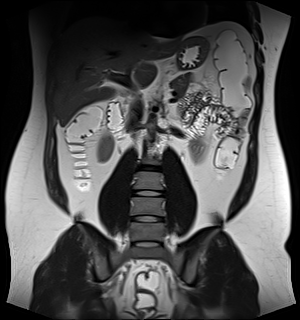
Bowel MRI (enterography), T2-weighted, coronal plane.
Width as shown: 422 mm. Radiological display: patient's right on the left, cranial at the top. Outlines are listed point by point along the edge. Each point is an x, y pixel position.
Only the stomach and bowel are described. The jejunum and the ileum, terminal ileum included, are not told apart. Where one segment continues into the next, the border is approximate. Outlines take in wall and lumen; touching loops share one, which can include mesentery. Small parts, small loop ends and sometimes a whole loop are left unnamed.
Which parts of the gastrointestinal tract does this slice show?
Seen on this image: the stomach to the left of the midline, the duodenum to the right of the midline, the small intestine to the left of the midline, the ascending colon to the right of the midline, the transverse colon to the left of the midline, the descending colon to the left of the midline, the sigmoid colon and the rectum.
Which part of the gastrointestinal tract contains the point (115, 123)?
Duodenum.
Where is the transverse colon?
Outline 224,29 232,29 236,33 244,48 245,56 243,56 237,50 231,48 228,45 221,47 215,46 215,39 217,35.
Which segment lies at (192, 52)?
Stomach.
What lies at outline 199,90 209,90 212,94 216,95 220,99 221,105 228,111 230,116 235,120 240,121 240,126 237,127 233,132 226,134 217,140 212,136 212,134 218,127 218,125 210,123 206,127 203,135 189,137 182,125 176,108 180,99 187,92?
Small intestine.
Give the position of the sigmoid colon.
Outline 149,269 156,270 160,275 159,286 154,291 151,291 147,288 148,283 144,277 136,276 134,279 137,273 141,271 147,271.
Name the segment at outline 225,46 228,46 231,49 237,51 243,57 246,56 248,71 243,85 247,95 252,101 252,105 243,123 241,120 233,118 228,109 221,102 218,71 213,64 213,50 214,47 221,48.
Descending colon.